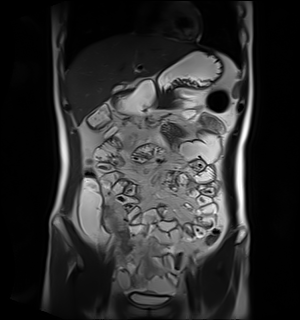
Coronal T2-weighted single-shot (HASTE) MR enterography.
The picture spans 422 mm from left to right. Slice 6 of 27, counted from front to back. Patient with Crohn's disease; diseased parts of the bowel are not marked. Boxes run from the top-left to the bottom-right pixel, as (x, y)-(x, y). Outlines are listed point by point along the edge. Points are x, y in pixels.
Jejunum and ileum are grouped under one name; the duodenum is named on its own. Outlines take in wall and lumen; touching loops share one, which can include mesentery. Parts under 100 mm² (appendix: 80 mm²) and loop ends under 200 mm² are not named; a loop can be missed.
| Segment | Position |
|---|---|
| stomach | outline (196, 49) (206, 49) (221, 58) (224, 68) (223, 73) (218, 80) (207, 88) (198, 90) (177, 87) (164, 94) (160, 94) (158, 92) (157, 105) (154, 108) (153, 112) (147, 117) (134, 117) (118, 114) (111, 104) (111, 96) (118, 91) (133, 88) (137, 83) (145, 78) (154, 80) (156, 76) (164, 68) (182, 57) (189, 51) |
| small intestine | outline (114, 136) (116, 136) (123, 145) (115, 151) (122, 161) (122, 163) (116, 167) (115, 170) (123, 172) (125, 178) (136, 182) (138, 186) (136, 195) (139, 198) (140, 202) (138, 205) (142, 212) (145, 212) (151, 208) (156, 207) (159, 204) (164, 203) (163, 206) (166, 207) (166, 212) (161, 219) (162, 221) (170, 222) (177, 220) (180, 226) (187, 225) (190, 223) (190, 220) (194, 217) (196, 209) (199, 205) (196, 200) (192, 199) (186, 193) (185, 183) (179, 185) (176, 192) (166, 184) (164, 180) (165, 171) (168, 168) (180, 169) (185, 164) (198, 160) (201, 160) (205, 165) (213, 164) (215, 167) (215, 177) (221, 185) (219, 190) (213, 197) (213, 201) (219, 209) (215, 226) (209, 230) (204, 236) (200, 237) (195, 241) (192, 242) (180, 239) (172, 243) (174, 246) (174, 253) (172, 255) (173, 267) (170, 269) (164, 268) (153, 259) (154, 256) (159, 257) (165, 254) (161, 252) (161, 250) (166, 246) (165, 244) (159, 242) (153, 237) (143, 238) (135, 235) (130, 242) (130, 244) (133, 246) (132, 250) (125, 254) (118, 246) (119, 236) (116, 232) (108, 228) (106, 223) (102, 219) (102, 208) (104, 205) (107, 205) (110, 207) (110, 210) (113, 212) (116, 221) (120, 225) (120, 228) (123, 230) (128, 227) (127, 223) (123, 219) (124, 217) (127, 216) (125, 206) (117, 203) (112, 198) (103, 193) (102, 185) (99, 182) (93, 158) (94, 150) (100, 145) (104, 139) (109, 140); box (104, 260)-(178, 295); box (130, 141)-(165, 163); outline (163, 121) (165, 121) (167, 123) (174, 122) (179, 124) (187, 132) (186, 136) (180, 138) (182, 142) (177, 146) (176, 151) (173, 151) (170, 148) (168, 142) (163, 134) (160, 132) (160, 126) |
| cecum | outline (86, 207) (91, 209) (99, 209) (102, 207) (101, 219) (104, 222) (107, 230) (112, 234) (105, 246) (93, 242) (79, 227) (76, 218) (76, 210) (77, 208) |
| ascending colon | box (76, 168)-(104, 208) |
| transverse colon | outline (103, 102) (106, 102) (111, 111) (112, 124) (117, 126) (117, 131) (122, 136) (121, 140) (119, 139) (117, 135) (114, 135) (109, 139) (105, 139) (103, 132) (100, 133) (92, 130) (86, 122) (85, 117) (90, 115); outline (146, 137) (149, 137) (150, 139) (147, 142) (145, 142) (136, 147) (135, 147) (130, 142) (131, 140) (137, 141) (140, 139) (144, 139); outline (158, 133) (161, 133) (167, 142) (169, 146) (168, 150) (163, 145) (160, 145) (153, 140) (154, 137); outline (180, 91) (190, 92) (194, 95) (198, 112) (210, 112) (221, 118) (226, 125) (226, 129) (221, 135) (222, 153) (211, 164) (205, 164) (201, 159) (193, 161) (186, 160) (177, 151) (178, 146) (183, 141) (192, 140) (197, 137) (196, 131) (199, 128) (197, 123) (188, 123) (180, 115) (182, 109) (180, 103) (181, 97) (179, 95); box (205, 88)-(230, 113) |
| sigmoid colon | box (175, 251)-(184, 270); box (205, 228)-(222, 246) |